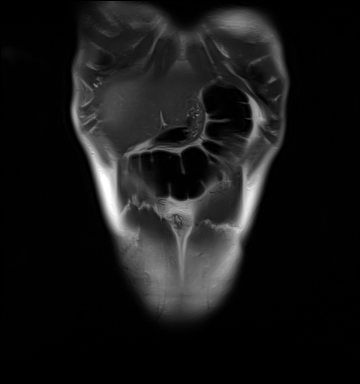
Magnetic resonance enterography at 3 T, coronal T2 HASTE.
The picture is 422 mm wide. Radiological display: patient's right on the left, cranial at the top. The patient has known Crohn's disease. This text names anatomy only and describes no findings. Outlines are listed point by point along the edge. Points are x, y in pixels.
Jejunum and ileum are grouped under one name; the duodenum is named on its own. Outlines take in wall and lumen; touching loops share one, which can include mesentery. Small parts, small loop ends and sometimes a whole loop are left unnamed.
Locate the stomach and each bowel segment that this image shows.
The stomach is seen at outline (194, 99) (200, 100) (204, 113) (202, 128) (198, 136) (194, 140) (180, 146) (156, 145) (154, 140) (160, 133) (172, 126) (184, 123) (187, 107).
Transverse colon: outline (213, 84) (234, 86) (247, 96) (253, 114) (253, 127) (250, 135) (246, 138) (243, 144) (237, 144) (229, 156) (214, 156) (221, 165) (222, 177) (220, 180) (206, 186) (199, 196) (185, 200) (176, 200) (170, 196) (156, 196) (142, 176) (131, 166) (129, 157) (135, 153) (153, 150) (180, 153) (190, 146) (198, 146) (202, 149) (202, 142) (208, 139) (205, 128) (210, 120) (204, 103) (203, 93) (206, 88).